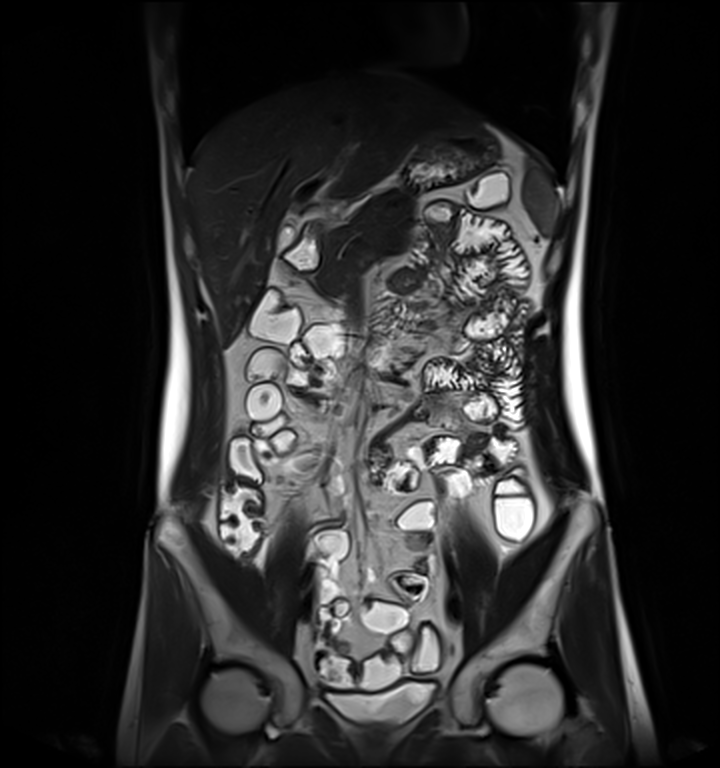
Coronal T2-weighted MRI of the abdomen and pelvis (MR enterography).
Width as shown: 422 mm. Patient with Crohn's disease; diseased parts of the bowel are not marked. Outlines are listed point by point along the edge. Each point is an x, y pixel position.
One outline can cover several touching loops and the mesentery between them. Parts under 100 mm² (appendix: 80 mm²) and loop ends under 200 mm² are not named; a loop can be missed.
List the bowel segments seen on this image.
The slice passes through the stomach, the duodenum to the right of the midline, the small intestine on both sides of the midline, the cecum to the right of the midline, the ascending colon to the right of the midline, the transverse colon to the left of the midline, the descending colon to the left of the midline and the sigmoid colon to the left of the midline.
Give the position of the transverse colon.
Outline 492,170 505,170 509,174 509,203 491,211 476,211 464,201 462,192 476,178.
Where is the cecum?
Outline 220,488 259,504 257,517 265,539 253,561 232,557 216,535 214,512.
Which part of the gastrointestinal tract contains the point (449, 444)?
Small intestine.
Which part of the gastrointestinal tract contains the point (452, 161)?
Stomach.